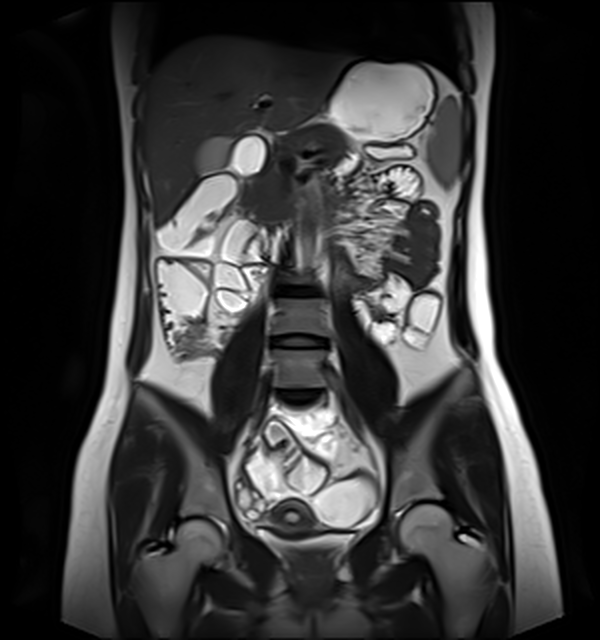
MR enterography, coronal T2-weighted HASTE.
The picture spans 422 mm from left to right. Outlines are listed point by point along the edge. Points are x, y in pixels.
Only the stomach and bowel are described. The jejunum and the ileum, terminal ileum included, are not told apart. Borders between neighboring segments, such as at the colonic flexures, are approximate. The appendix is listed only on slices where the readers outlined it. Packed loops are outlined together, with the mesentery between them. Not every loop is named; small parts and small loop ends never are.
The stomach lies at outline 358,60 415,62 433,74 437,101 427,123 415,135 397,143 364,143 336,127 326,117 330,92 342,72.
Duodenum, 3 separate parts: outline 246,134 263,136 269,144 269,157 263,171 249,179 242,179 232,173 232,168 228,165 228,152 230,146; outline 252,218 264,224 289,222 293,226 289,237 281,246 279,261 275,265 266,261 262,232; outline 330,172 347,174 347,193 351,194 349,197 336,195.
The small intestine (jejunum and ileum) lies in 5 separate regions: outline 196,318 205,320 205,333 203,335 196,335 193,331 188,331 190,320; outline 238,218 251,218 253,241 269,264 269,271 259,295 241,313 232,317 226,315 214,299 212,274 214,264 220,261 222,236; outline 256,436 261,451 281,472 281,497 273,503 248,485 242,471 242,460; outline 320,410 329,410 337,418 331,428 337,440 337,451 333,457 320,457 314,451 311,441 296,437 284,423 284,416 303,416; outline 346,152 359,152 365,165 374,172 394,164 413,166 423,178 419,197 431,200 439,210 439,271 421,291 411,296 403,312 403,329 389,345 378,343 354,311 350,274 375,276 380,267 380,256 392,251 392,236 405,234 406,230 395,217 374,213 367,201 348,193 348,174 340,163.
Cecum: outline 164,312 187,314 187,331 203,338 209,346 209,353 198,355 191,361 174,361 168,355 160,333 160,318.
Ascending colon: outline 220,170 231,172 239,180 239,195 229,206 227,215 211,228 217,239 207,258 213,264 207,313 190,319 187,313 164,311 160,317 154,275 154,262 160,250 154,234 204,176 217,174.
The descending colon appears in 2 parts: outline 368,142 409,142 417,150 417,155 409,161 374,165 362,151; outline 422,290 435,290 441,296 441,313 427,345 423,349 412,349 402,339 406,321 404,312 412,296.
The sigmoid colon occupies outline 268,416 279,418 312,454 329,466 332,482 354,470 367,472 377,484 375,505 351,525 324,521 309,497 292,493 284,483 286,454 281,447 272,451 262,439 262,426.